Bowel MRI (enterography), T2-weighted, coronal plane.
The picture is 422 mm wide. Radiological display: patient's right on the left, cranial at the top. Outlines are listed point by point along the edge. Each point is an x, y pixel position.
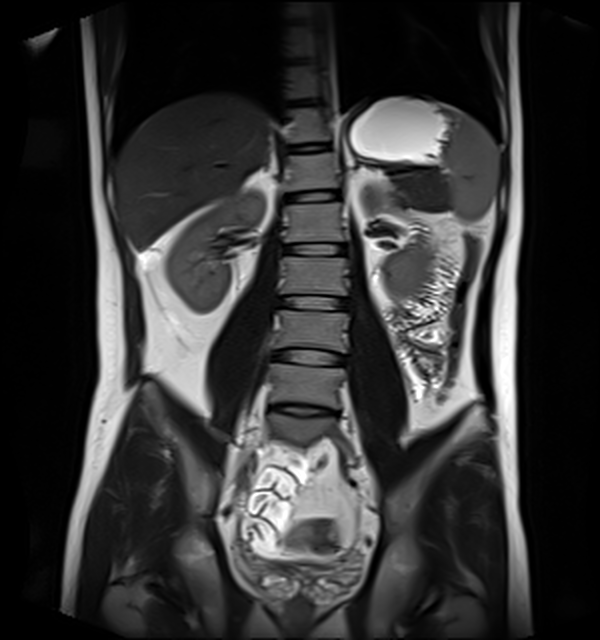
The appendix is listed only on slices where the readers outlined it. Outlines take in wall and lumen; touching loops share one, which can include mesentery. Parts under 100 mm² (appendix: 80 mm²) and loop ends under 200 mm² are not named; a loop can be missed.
This slice shows the stomach on the patient's left, the small bowel on both sides of the midline, the descending colon on the patient's left, the sigmoid colon and the rectum.
{"stomach": "outline 386,96 441,102 445,117 451,122 443,163 386,163 354,153 348,141 352,122", "small bowel": "outline 272,442 291,444 309,460 307,475 291,498 291,525 277,540 281,563 258,557 242,535 242,520 250,503 248,492 258,475 258,456 254,448; outline 410,210 431,224 437,251 449,254 461,270 459,283 449,302 449,357 443,370 443,383 439,387 430,387 423,397 413,401 410,401 408,378 396,359 396,346 384,317 386,310 400,298 423,290 432,275 430,248 412,233 408,223", "descending colon": "outline 462,232 477,234 483,242 481,265 465,306 465,331 461,338 461,355 453,376 453,385 447,401 438,405 434,401 434,394 446,381 450,357 450,304 462,275", "sigmoid colon": "outline 310,516 339,522 339,547 333,553 316,553 305,549 296,553 286,549 288,532 300,520 305,522", "rectum": "outline 296,594 309,598 315,604 311,621 305,629 298,629 290,623 284,607"}